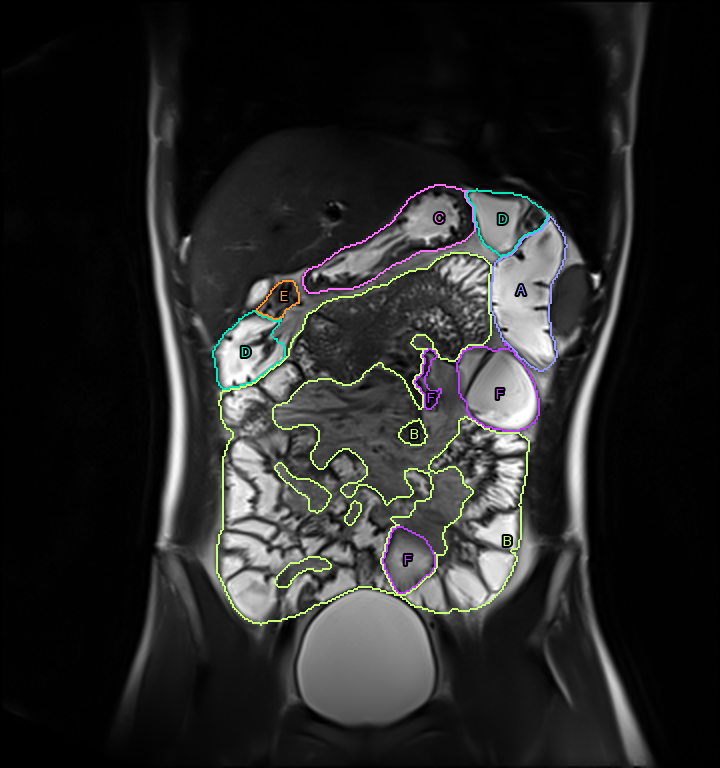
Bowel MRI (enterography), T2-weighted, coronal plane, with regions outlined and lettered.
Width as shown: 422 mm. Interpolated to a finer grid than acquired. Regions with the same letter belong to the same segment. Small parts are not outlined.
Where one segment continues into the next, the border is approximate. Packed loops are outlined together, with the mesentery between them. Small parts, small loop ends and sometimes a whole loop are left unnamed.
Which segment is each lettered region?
A: descending colon
B: small intestine
C: stomach
D: transverse colon
E: ascending colon
F: sigmoid colon